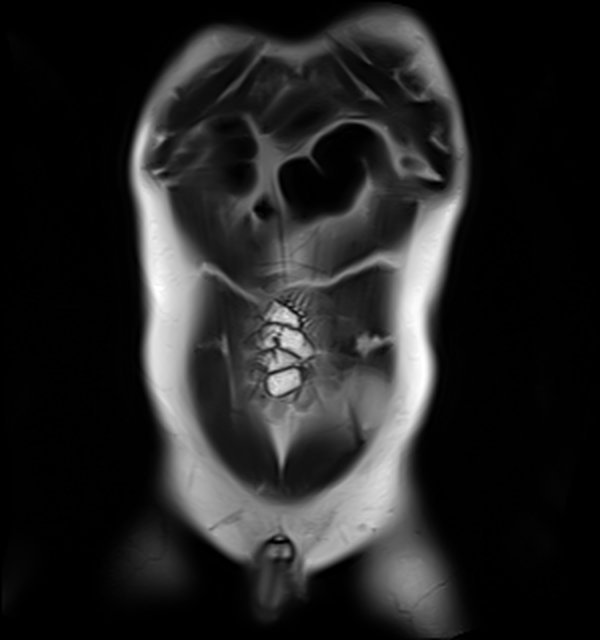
MR enterography, coronal T2-weighted HASTE.
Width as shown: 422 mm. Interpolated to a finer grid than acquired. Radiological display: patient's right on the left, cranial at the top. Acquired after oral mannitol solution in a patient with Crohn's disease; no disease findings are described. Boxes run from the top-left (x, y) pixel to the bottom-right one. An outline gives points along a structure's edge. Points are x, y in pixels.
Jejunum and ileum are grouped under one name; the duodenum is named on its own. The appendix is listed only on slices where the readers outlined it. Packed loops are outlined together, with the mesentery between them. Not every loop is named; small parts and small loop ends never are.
The slice passes through the stomach, the small intestine and the transverse colon on both sides of the midline.
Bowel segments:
- Stomach: outline 320,96 329,96 339,102 339,113 329,123 306,133 297,143 276,143 272,139 286,120 297,116 310,100
- Small intestine: box (244, 288) to (325, 423)
- Transverse colon: box (210, 116) to (257, 197); box (276, 122) to (395, 227)